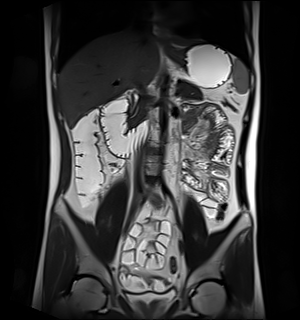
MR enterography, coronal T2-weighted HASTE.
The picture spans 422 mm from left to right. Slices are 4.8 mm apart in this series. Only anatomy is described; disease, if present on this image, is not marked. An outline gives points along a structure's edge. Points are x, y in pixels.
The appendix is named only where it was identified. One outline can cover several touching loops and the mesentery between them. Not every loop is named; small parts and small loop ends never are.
Seen on this image: the stomach on the patient's left, the duodenum on both sides of the midline, the small intestine (jejunum and ileum) on both sides of the midline, the ascending colon on the patient's right, the transverse colon on the patient's right, the descending colon on the patient's left and the sigmoid colon on the patient's left.
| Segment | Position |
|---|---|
| stomach | outline 197,44 219,45 231,55 232,71 228,79 214,89 200,88 195,85 189,79 185,71 184,52 189,47 |
| duodenum | outline 124,93 127,95 129,101 126,116 127,128 133,128 139,122 147,118 149,133 146,140 142,143 140,149 131,158 122,159 113,156 106,148 102,129 99,124 99,107; outline 204,101 208,102 205,107 201,109 193,107 188,109 183,114 181,114 179,108 182,103 186,102 189,104 193,104 |
| small intestine (jejunum and ileum) | outline 100,134 103,137 103,143 105,148 113,157 122,160 126,159 125,164 117,171 113,172 110,175 109,187 105,187 106,176 104,172 103,162 100,157 100,148 96,144 99,140; outline 146,199 151,205 152,216 147,223 143,224 142,232 136,237 136,242 138,244 143,238 154,239 159,232 154,227 155,220 166,220 170,222 172,225 172,231 165,253 164,265 158,270 133,264 127,266 126,268 130,274 138,274 146,278 152,276 163,277 171,284 170,287 161,294 156,294 149,291 138,294 128,294 124,292 119,279 119,260 122,254 121,250 125,237 128,233 127,230 132,225 135,217 141,210; outline 209,102 219,102 219,108 225,115 228,123 232,126 236,137 232,158 228,164 229,172 226,179 228,194 217,206 214,217 209,217 202,211 197,199 191,193 185,191 179,179 178,170 181,161 180,143 174,139 172,131 173,121 182,118 185,113 190,109 196,108 201,110 205,108 |
| ascending colon | outline 71,128 74,130 87,128 99,133 98,140 95,144 99,148 99,157 102,163 105,178 94,199 83,207 79,205 79,200 73,181 74,167 73,143 70,135 |
| transverse colon | outline 94,108 98,108 98,124 101,129 100,132 87,127 76,129 72,128 72,126 81,116 88,113 |
| descending colon | outline 226,202 227,206 224,210 224,217 221,220 218,220 215,216 218,207 221,203; outline 224,97 225,97 233,106 237,108 238,110 237,113 234,112 229,107 224,106 221,103 220,101 222,100 |
| sigmoid colon | outline 173,255 176,259 177,271 175,274 171,274 170,265 168,262 169,259 |